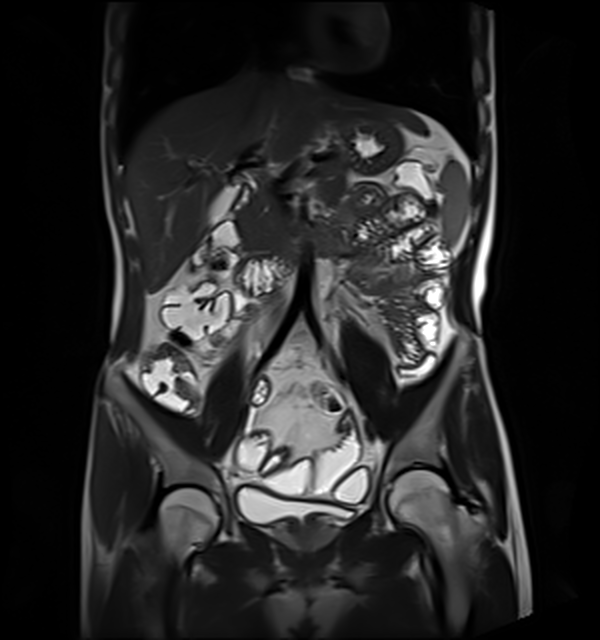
Coronal T2-weighted single-shot (HASTE) MR enterography.
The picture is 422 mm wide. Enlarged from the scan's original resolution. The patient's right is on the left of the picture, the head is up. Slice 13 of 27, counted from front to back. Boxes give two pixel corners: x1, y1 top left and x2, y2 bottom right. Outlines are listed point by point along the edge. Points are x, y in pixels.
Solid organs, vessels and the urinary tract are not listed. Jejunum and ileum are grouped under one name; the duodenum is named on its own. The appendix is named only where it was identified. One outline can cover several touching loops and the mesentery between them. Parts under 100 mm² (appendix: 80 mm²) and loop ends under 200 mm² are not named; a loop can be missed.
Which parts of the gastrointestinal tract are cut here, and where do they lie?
The stomach occupies box x1=342 y1=118 x2=403 y2=173.
Duodenum, 3 separate parts: box x1=232 y1=182 x2=253 y2=211; box x1=232 y1=254 x2=295 y2=297; box x1=312 y1=206 x2=335 y2=241.
Small bowel, 3 separate parts: outline 182,354 197,374 197,409 188,409 188,398 182,397 178,391 180,372 176,369 176,358; outline 260,376 269,378 271,393 257,408 253,423 260,430 271,430 271,449 287,446 292,462 331,448 340,441 340,434 336,431 340,416 324,411 314,399 310,386 314,382 323,382 343,394 357,422 361,457 333,484 331,491 321,495 280,495 268,489 257,473 246,473 234,463 234,448 244,435 244,418 248,417 252,386; outline 362,180 381,184 388,194 413,192 425,204 431,221 437,224 441,239 451,252 445,297 439,310 439,339 433,351 428,351 413,367 398,365 376,308 366,305 368,298 348,283 348,260 330,255 324,249 326,236 344,223 342,206 350,188.
The cecum is seen at outline 160,344 165,344 171,350 171,357 175,360 175,369 179,372 177,391 189,402 185,413 176,413 173,407 158,403 144,391 138,379 142,358 155,352.
The ascending colon is seen at outline 168,332 183,334 191,344 189,349 184,349 175,359 172,357 172,350 166,345.
The transverse colon lies in 2 separate regions: outline 224,220 235,224 241,243 233,250 237,254 237,263 225,279 217,280 217,291 239,292 245,298 245,305 221,329 190,343 183,333 174,333 162,325 158,306 164,292 178,286 193,286 210,275 203,267 192,273 186,264 208,239 212,228; box x1=394 y1=158 x2=423 y2=189.
The descending colon appears in 2 parts: outline 430,352 435,352 435,361 423,373 413,379 396,375 396,366 413,368; outline 424,174 429,178 431,189 435,192 437,200 437,215 435,217 432,217 428,206 412,189 414,184 424,177.
The sigmoid colon lies at outline 356,466 367,466 371,470 369,495 359,505 338,503 332,499 330,492.